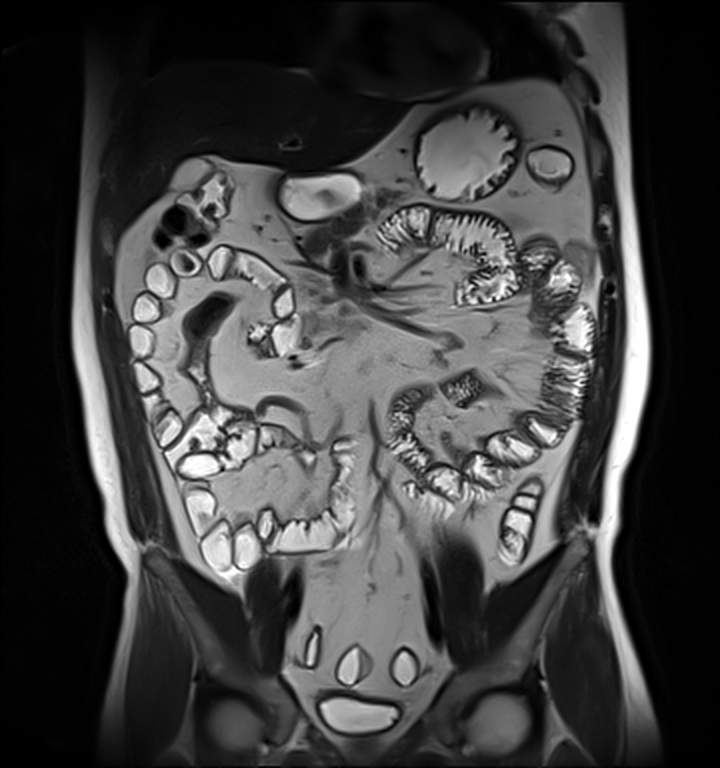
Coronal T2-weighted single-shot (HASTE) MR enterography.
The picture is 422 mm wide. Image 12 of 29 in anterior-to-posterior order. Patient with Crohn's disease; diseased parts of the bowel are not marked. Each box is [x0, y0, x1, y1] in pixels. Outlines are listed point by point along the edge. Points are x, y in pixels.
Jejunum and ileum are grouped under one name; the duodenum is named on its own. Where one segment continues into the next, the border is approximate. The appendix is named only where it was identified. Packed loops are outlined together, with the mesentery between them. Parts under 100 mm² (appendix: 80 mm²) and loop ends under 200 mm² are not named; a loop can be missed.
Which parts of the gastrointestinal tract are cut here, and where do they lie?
The stomach appears in 2 parts: box [270, 170, 367, 223]; box [412, 102, 523, 203].
The duodenum is seen at box [302, 314, 363, 345].
The small intestine appears in 2 parts: outline 188,244 206,250 216,244 251,250 285,274 295,292 305,345 295,352 291,363 287,359 258,359 248,349 244,336 250,322 272,321 270,296 243,281 216,283 200,277 186,283 169,302 169,313 153,324 155,351 149,365 163,378 163,395 182,416 198,405 196,386 178,371 186,353 182,318 208,292 233,292 237,305 211,342 209,371 217,395 228,404 248,408 270,394 291,398 297,404 295,411 272,409 265,419 285,426 317,452 313,469 304,469 289,451 270,449 252,457 241,469 210,477 209,487 217,498 217,517 225,518 235,528 255,520 258,510 266,504 273,506 280,520 319,514 328,507 332,486 340,477 332,463 332,446 355,440 359,449 353,464 353,493 357,496 353,523 365,526 365,541 357,551 340,547 313,553 264,555 251,569 231,579 216,575 204,563 198,538 182,507 178,482 146,421 126,337 132,321 130,306 134,296 144,289 146,266 167,260; outline 414,202 489,212 511,228 518,244 534,234 551,236 561,255 579,270 579,299 591,308 597,320 595,369 579,419 563,441 546,449 535,463 516,471 493,497 460,505 447,519 430,515 402,491 404,482 414,476 386,445 394,394 412,384 431,384 435,388 442,380 468,368 477,370 481,379 497,390 495,395 478,399 465,409 436,391 417,410 413,420 415,435 436,460 451,462 442,443 444,434 456,448 477,450 482,436 510,427 514,412 536,407 540,380 554,350 552,340 542,335 528,317 527,293 518,293 489,311 456,303 458,286 476,269 471,257 445,249 418,255 413,247 394,253 378,241 376,228 380,222 396,208.
Transverse colon, 2 separate parts: box [156, 172, 233, 247]; box [524, 144, 575, 191].
The descending colon is seen at outline 568,242 583,242 591,246 597,264 595,281 584,283 580,266 564,255 564,246.
The sigmoid colon appears in 4 parts: box [300, 624, 323, 669]; box [334, 644, 373, 687]; box [388, 646, 421, 687]; box [496, 486, 545, 567].